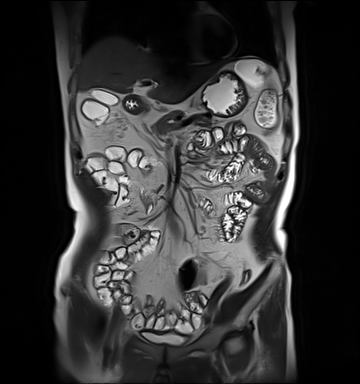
Coronal T2-weighted single-shot (HASTE) MR enterography.
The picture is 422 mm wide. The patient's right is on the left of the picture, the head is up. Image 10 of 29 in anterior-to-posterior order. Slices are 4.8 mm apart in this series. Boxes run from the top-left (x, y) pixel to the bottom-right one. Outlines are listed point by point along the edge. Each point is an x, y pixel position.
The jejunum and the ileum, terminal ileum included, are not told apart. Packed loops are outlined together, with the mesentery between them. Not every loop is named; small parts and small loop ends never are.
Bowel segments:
- Stomach: box (122, 94) to (149, 114); box (201, 71) to (247, 117)
- Duodenum: box (185, 129) to (212, 159)
- Small intestine: outline 108,146 124,148 125,161 123,163 125,165 125,172 130,180 130,183 125,185 129,191 126,196 131,199 130,203 126,206 112,209 109,209 107,205 112,191 100,188 100,185 92,177 93,173 87,170 83,163 93,152 103,154 105,148; outline 119,222 132,223 144,229 148,225 152,225 159,230 159,241 154,247 154,250 130,268 133,273 127,290 132,295 132,308 137,307 141,313 145,308 146,296 149,295 151,297 152,307 155,307 159,300 164,300 163,309 167,313 178,311 179,302 182,303 184,308 188,309 184,294 199,291 207,297 207,301 206,306 200,314 200,325 197,329 194,329 191,334 168,328 166,330 158,330 152,327 133,328 131,325 132,319 127,318 123,313 122,304 118,300 114,299 110,306 105,306 100,299 98,290 93,283 93,278 96,276 94,268 96,265 99,265 97,261 99,254 104,251 106,252 107,247 112,245 115,240 120,240 123,237 111,231 111,228; outline 133,149 141,149 145,156 150,156 162,163 153,165 149,170 144,172 141,171 140,167 136,166 133,168 128,162 129,153; outline 236,122 244,124 247,134 257,137 264,146 265,151 272,156 276,163 274,172 270,177 266,177 260,167 256,169 254,160 250,157 240,170 240,175 232,182 214,183 204,179 199,173 200,171 207,171 214,168 221,169 231,158 236,155 219,154 216,151 216,147 222,141 233,138 232,124; outline 206,197 210,199 215,213 214,216 210,218 203,207 199,205 201,199; box (210, 126) to (224, 143); box (216, 191) to (252, 242); box (244, 181) to (269, 199)
- Transverse colon: box (80, 98) to (109, 125); outline 238,73 260,73 264,78 263,84 260,87 252,86 238,75
- Descending colon: box (234, 57) to (270, 76); box (253, 88) to (279, 136)
- Sigmoid colon: box (176, 256) to (207, 293); outline 244,265 245,266 246,270 248,269 251,270 251,274 250,275 250,278 245,284 240,285 239,284 242,280 243,266